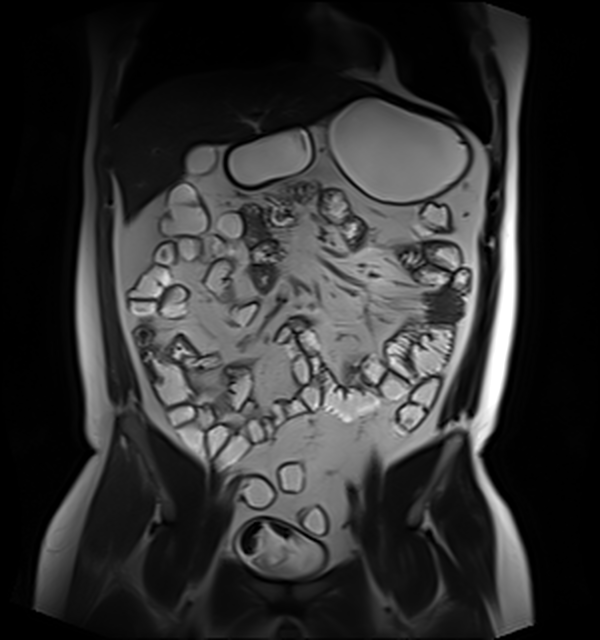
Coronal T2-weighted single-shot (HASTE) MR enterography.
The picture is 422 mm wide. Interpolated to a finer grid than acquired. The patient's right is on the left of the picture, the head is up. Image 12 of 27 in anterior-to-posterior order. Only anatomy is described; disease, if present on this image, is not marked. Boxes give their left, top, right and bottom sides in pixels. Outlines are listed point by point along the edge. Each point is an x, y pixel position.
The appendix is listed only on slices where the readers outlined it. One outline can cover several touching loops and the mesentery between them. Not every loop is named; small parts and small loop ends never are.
Seen on this image: the stomach on both sides of the midline, the small intestine on both sides of the midline, the ascending colon on the patient's right, the transverse colon on both sides of the midline, the descending colon on the patient's left and the sigmoid colon on both sides of the midline.
The stomach lies in 2 separate regions: box left=224, top=126, right=315, bottom=191; box left=326, top=96, right=473, bottom=205.
The small intestine appears in 2 parts: outline (300, 180) (315, 180) (322, 186) (343, 190) (353, 213) (363, 218) (377, 245) (362, 245) (354, 251) (342, 239) (340, 228) (326, 221) (313, 203) (296, 205) (297, 219) (293, 225) (271, 228) (271, 235) (285, 250) (285, 255) (275, 264) (277, 279) (269, 293) (258, 293) (250, 279) (250, 254) (246, 244) (241, 239) (231, 242) (235, 250) (235, 269) (231, 276) (235, 297) (240, 304) (250, 300) (259, 300) (261, 304) (255, 319) (247, 327) (230, 325) (228, 306) (220, 303) (202, 283) (208, 267) (207, 259) (180, 261) (171, 266) (173, 281) (189, 290) (187, 311) (183, 317) (168, 319) (152, 315) (138, 319) (126, 309) (126, 292) (152, 263) (156, 244) (182, 236) (207, 240) (216, 233) (216, 222) (224, 212) (237, 210) (248, 202) (265, 206) (268, 203) (266, 196) (281, 196) (286, 186); outline (394, 238) (413, 238) (418, 244) (424, 240) (455, 242) (463, 252) (463, 265) (471, 270) (465, 315) (457, 326) (453, 355) (441, 375) (434, 373) (424, 377) (411, 388) (407, 397) (399, 401) (384, 401) (375, 411) (349, 423) (323, 409) (296, 415) (282, 423) (271, 439) (254, 445) (227, 473) (218, 473) (205, 457) (192, 453) (168, 423) (166, 412) (160, 405) (162, 400) (152, 391) (152, 380) (140, 361) (140, 354) (148, 346) (155, 346) (161, 352) (172, 338) (185, 334) (191, 342) (192, 354) (201, 356) (217, 352) (221, 356) (221, 365) (209, 371) (194, 371) (177, 364) (186, 380) (189, 378) (190, 382) (199, 382) (206, 388) (226, 387) (220, 381) (226, 364) (255, 360) (257, 363) (249, 368) (253, 374) (251, 397) (257, 402) (259, 413) (267, 414) (276, 398) (291, 398) (298, 389) (290, 371) (286, 348) (274, 341) (274, 334) (290, 316) (305, 316) (319, 338) (319, 353) (325, 365) (341, 382) (342, 362) (348, 356) (358, 352) (381, 356) (384, 340) (402, 327) (408, 314) (424, 315) (420, 296) (426, 288) (406, 273) (396, 259) (395, 249) (380, 247) (382, 242).
The ascending colon lies at box left=134, top=324, right=151, bottom=347.
Transverse colon, 2 separate parts: box left=158, top=182, right=211, bottom=237; box left=412, top=200, right=453, bottom=237.
The descending colon lies at outline (434, 374) (441, 376) (441, 389) (435, 398) (433, 409) (426, 411) (410, 401) (410, 392).
Sigmoid colon, 4 separate parts: box left=234, top=474, right=277, bottom=511; box left=276, top=460, right=305, bottom=495; box left=296, top=504, right=329, bottom=535; box left=392, top=398, right=429, bottom=437.